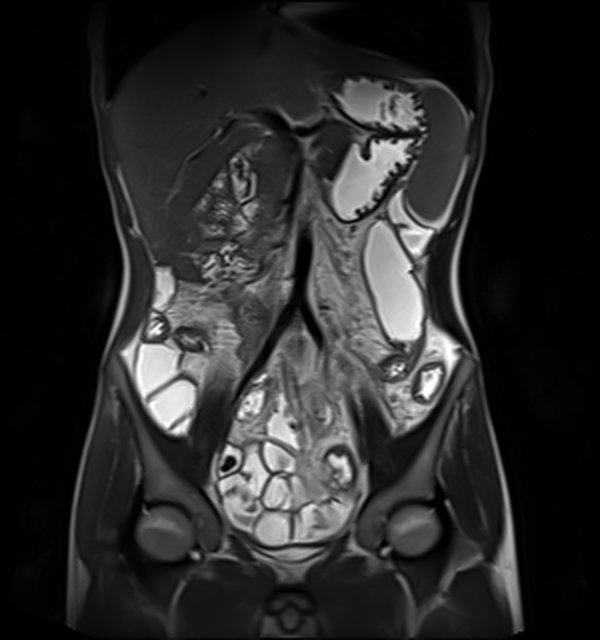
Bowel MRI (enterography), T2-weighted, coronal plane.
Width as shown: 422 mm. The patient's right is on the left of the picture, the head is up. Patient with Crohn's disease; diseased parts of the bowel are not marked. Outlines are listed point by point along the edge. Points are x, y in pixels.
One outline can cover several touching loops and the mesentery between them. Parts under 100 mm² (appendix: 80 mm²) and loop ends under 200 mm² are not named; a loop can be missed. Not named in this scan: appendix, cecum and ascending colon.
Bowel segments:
- Stomach: outline (356, 72) (387, 76) (417, 86) (427, 112) (429, 131) (417, 140) (415, 157) (409, 169) (397, 180) (381, 205) (361, 221) (342, 223) (326, 205) (324, 192) (348, 146) (352, 142) (365, 142) (372, 132) (340, 115) (328, 90) (342, 76)
- Small intestine (jejunum and ileum): outline (256, 140) (265, 142) (263, 151) (245, 159) (255, 172) (255, 197) (261, 211) (243, 239) (251, 242) (261, 254) (263, 275) (241, 287) (262, 308) (269, 310) (273, 323) (263, 330) (251, 357) (242, 361) (236, 355) (240, 345) (234, 335) (236, 322) (220, 307) (218, 298) (208, 295) (201, 285) (179, 282) (175, 299) (165, 312) (169, 325) (172, 330) (192, 324) (203, 328) (209, 336) (211, 351) (186, 353) (181, 358) (179, 371) (195, 380) (199, 395) (193, 410) (195, 423) (191, 431) (172, 439) (166, 435) (165, 429) (152, 423) (146, 400) (138, 393) (134, 381) (136, 340) (144, 327) (144, 310) (152, 295) (150, 274) (154, 265) (154, 248) (164, 241) (166, 226) (174, 215) (176, 198) (192, 186) (205, 184) (232, 154) (241, 154) (244, 146); outline (278, 392) (287, 396) (303, 422) (305, 447) (295, 454) (295, 473) (303, 480) (305, 501) (319, 502) (328, 497) (328, 490) (322, 487) (322, 482) (328, 472) (333, 472) (339, 487) (353, 492) (355, 503) (343, 527) (333, 535) (319, 541) (270, 547) (260, 543) (245, 527) (232, 523) (224, 513) (216, 493) (216, 458) (226, 442) (241, 446) (266, 437) (264, 426) (274, 409); outline (262, 374) (267, 374) (271, 383) (267, 386) (267, 401) (261, 413) (251, 421) (238, 421) (236, 408) (240, 398) (250, 387) (252, 380) (261, 378); outline (318, 400) (327, 400) (333, 406) (335, 414) (331, 429) (321, 437) (312, 435) (310, 431) (312, 408)
- Transverse colon: outline (376, 216) (387, 216) (403, 240) (413, 277) (425, 296) (429, 320) (423, 357) (415, 373) (412, 371) (395, 383) (382, 383) (370, 371) (374, 362) (394, 351) (384, 343) (364, 269) (368, 230)
- Descending colon: outline (396, 190) (403, 192) (403, 205) (411, 217) (435, 230) (427, 253) (421, 260) (419, 271) (416, 271) (410, 261) (408, 248) (398, 230) (390, 223) (390, 214) (384, 211) (390, 196); outline (434, 360) (445, 362) (447, 368) (441, 385) (438, 387) (412, 383) (418, 368)
- Sigmoid colon: outline (340, 444) (349, 446) (357, 468) (357, 483) (351, 489) (340, 487) (338, 478) (322, 459) (324, 452); outline (410, 384) (437, 386) (437, 393) (427, 403) (416, 403) (410, 395)